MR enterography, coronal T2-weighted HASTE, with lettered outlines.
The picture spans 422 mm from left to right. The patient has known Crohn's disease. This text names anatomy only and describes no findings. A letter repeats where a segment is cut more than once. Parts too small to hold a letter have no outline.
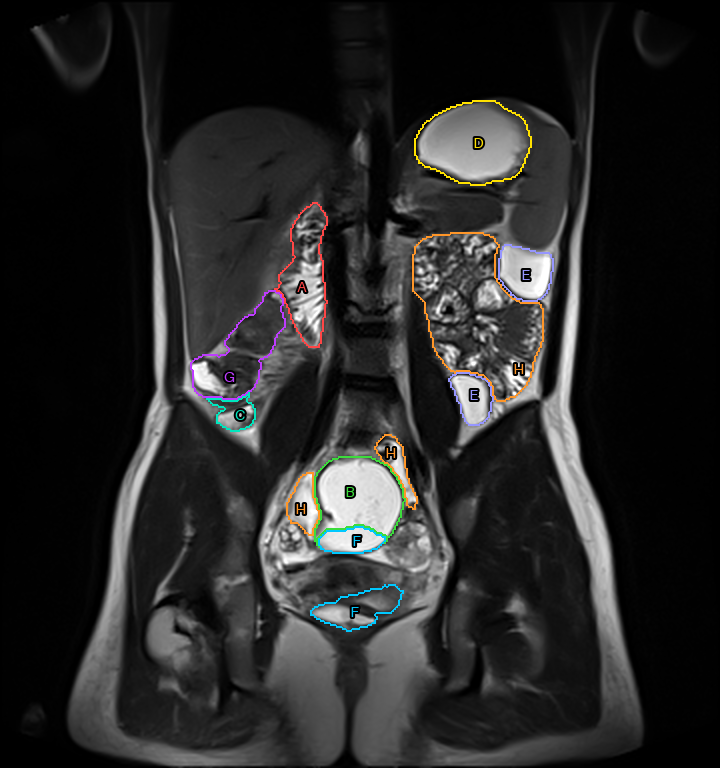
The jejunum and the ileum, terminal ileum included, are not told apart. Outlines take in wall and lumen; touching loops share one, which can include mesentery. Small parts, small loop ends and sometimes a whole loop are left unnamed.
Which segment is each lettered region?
A: duodenum
B: sigmoid colon
C: cecum
D: stomach
E: descending colon
F: rectum
G: ascending colon
H: small intestine (jejunum and ileum)